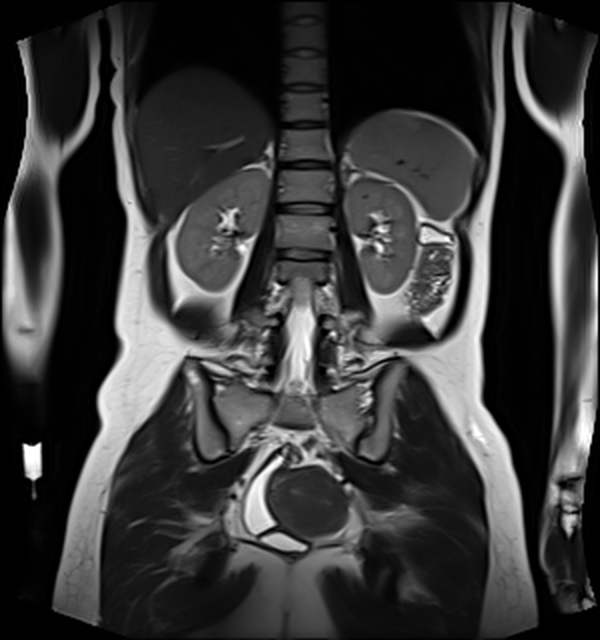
Magnetic resonance enterography at 3 T, coronal T2 HASTE.
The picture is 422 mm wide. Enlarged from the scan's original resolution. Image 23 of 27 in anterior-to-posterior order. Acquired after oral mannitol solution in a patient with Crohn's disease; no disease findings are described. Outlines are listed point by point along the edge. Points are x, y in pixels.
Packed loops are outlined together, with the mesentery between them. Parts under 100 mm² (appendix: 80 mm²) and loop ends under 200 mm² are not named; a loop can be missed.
The jejunum/ileum is seen at outline 434,242 451,242 447,245 453,252 453,277 439,309 423,319 414,319 404,307 404,290 414,275 414,264 420,250.
The descending colon is seen at outline 418,212 425,214 436,224 443,224 451,232 453,241 434,241 420,245 416,241.
Sigmoid colon: outline 308,438 315,440 315,447 311,450 309,457 306,457 301,463 284,467 288,461 288,444 286,442 301,446.
The rectum lies at outline 282,444 287,444 287,461 283,467 271,474 265,499 277,518 277,527 280,530 311,544 307,553 278,551 262,543 244,529 240,519 242,500 252,476 260,469 264,460.